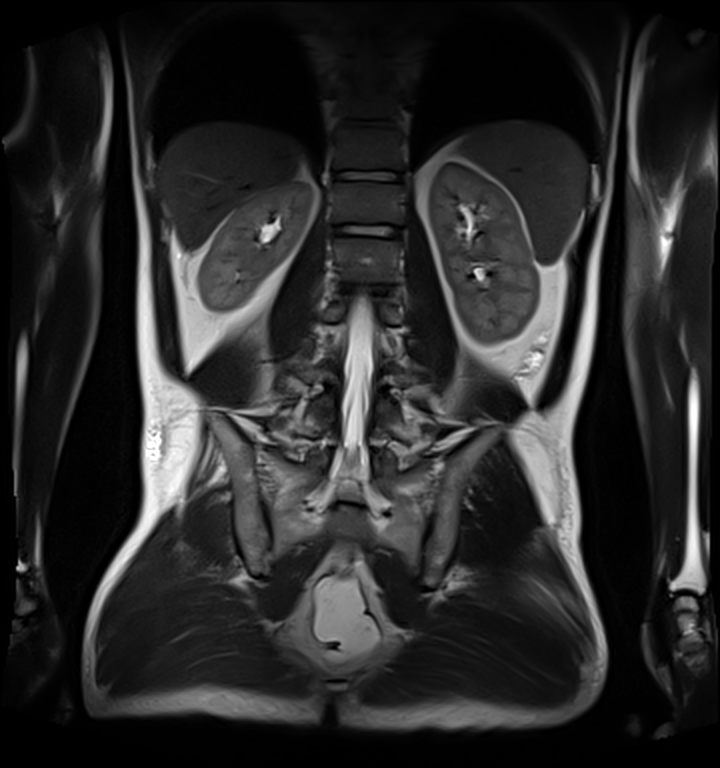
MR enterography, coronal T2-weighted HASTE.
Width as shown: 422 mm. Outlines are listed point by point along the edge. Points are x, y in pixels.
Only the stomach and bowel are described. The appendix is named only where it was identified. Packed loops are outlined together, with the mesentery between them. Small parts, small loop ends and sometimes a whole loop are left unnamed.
The slice passes through the descending colon on the patient's left and the rectum.
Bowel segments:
- Descending colon: outline 540,336 545,338 545,357 541,365 531,375 516,379 514,374 524,354
- Rectum: outline 342,572 351,572 361,580 383,639 363,661 332,665 324,661 320,646 310,633 310,598 312,586 320,576